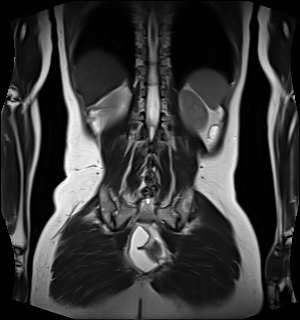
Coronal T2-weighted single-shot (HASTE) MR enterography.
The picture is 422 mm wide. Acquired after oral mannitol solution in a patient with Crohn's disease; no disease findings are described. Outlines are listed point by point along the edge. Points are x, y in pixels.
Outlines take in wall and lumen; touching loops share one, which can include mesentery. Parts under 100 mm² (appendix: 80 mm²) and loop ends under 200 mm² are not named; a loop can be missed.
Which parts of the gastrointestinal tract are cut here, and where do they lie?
This slice shows the descending colon to the left of the midline and the rectum.
The descending colon lies at outline (213, 124) (216, 124) (219, 127) (219, 131) (215, 139) (210, 141) (208, 139) (208, 130).
Rectum: outline (138, 225) (145, 228) (150, 234) (150, 238) (144, 247) (149, 257) (156, 265) (148, 272) (143, 272) (135, 267) (127, 253) (130, 237) (133, 230).